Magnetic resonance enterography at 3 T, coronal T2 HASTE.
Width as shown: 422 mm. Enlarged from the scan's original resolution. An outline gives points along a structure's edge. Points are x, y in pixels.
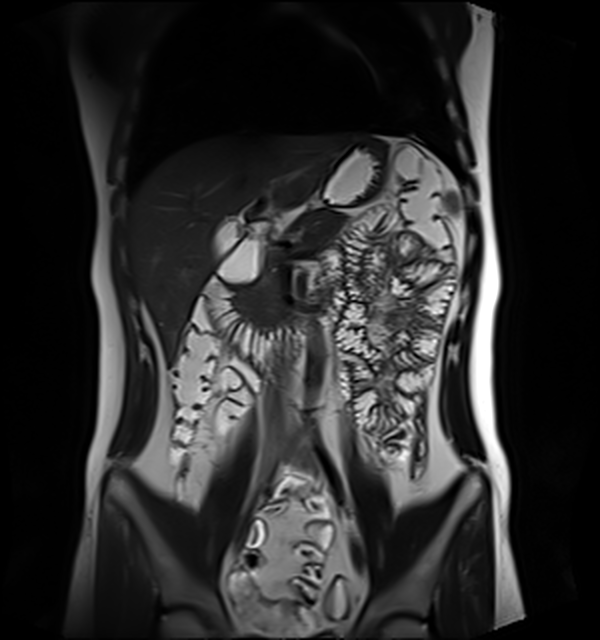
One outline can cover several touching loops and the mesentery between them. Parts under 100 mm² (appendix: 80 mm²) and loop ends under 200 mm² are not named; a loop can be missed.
Seen on this image: the stomach to the left of the midline, the duodenum on both sides of the midline, the small intestine (jejunum and ileum) on both sides of the midline, the appendix to the right of the midline, the ascending colon to the right of the midline, the transverse colon to the left of the midline, the descending colon to the left of the midline and the sigmoid colon to the left of the midline.
{"stomach": "outline (372, 138) (383, 140) (389, 148) (387, 179) (381, 191) (377, 197) (357, 207) (328, 207) (320, 199) (320, 188) (326, 176) (352, 146)", "duodenum": "outline (254, 222) (259, 226) (257, 237) (263, 248) (263, 273) (253, 285) (235, 286) (233, 305) (262, 328) (312, 317) (314, 306) (310, 294) (322, 269) (318, 256) (336, 238) (349, 232) (349, 241) (343, 246) (341, 278) (345, 303) (339, 310) (335, 325) (324, 329) (314, 323) (303, 338) (297, 357) (293, 361) (278, 361) (267, 375) (260, 375) (226, 347) (212, 327) (204, 301) (204, 290) (216, 264)", "small intestine (jejunum and ileum)": "outline (232, 358) (249, 364) (263, 376) (263, 385) (245, 415) (225, 435) (220, 435) (214, 427) (216, 404) (224, 397) (218, 383) (218, 374); outline (286, 474) (305, 478) (309, 489) (325, 498) (335, 526) (335, 537) (323, 562) (323, 583) (313, 606) (317, 625) (301, 639) (276, 639) (246, 625) (234, 611) (226, 589) (226, 576) (236, 561) (246, 530) (259, 516) (267, 524) (267, 539) (259, 548) (265, 556) (265, 563) (253, 574) (253, 581) (268, 600) (293, 600) (296, 597) (288, 587) (288, 580) (300, 573) (302, 562) (292, 553) (292, 546) (300, 540) (310, 539) (304, 526) (316, 516) (302, 505) (297, 495) (289, 496) (287, 507) (281, 513) (260, 511) (274, 486); outline (376, 204) (395, 210) (403, 227) (415, 234) (438, 262) (457, 274) (455, 293) (439, 336) (433, 381) (427, 386) (427, 391) (419, 392) (419, 405) (413, 416) (415, 437) (411, 444) (411, 459) (393, 465) (380, 463) (378, 456) (364, 443) (362, 432) (346, 409) (346, 400) (340, 393) (336, 377) (338, 354) (332, 339) (332, 328) (338, 323) (342, 306) (346, 303) (342, 285) (344, 246) (350, 241) (350, 232) (346, 230) (366, 208), not counting the area inside outline (372, 320) (379, 320) (387, 332) (379, 343) (374, 343) (368, 335) (368, 324)", "appendix": "outline (184, 466) (187, 468) (187, 473) (183, 478) (183, 497) (180, 501) (180, 498) (178, 497) (178, 476)", "ascending colon": "outline (200, 294) (219, 342) (219, 355) (211, 378) (211, 397) (203, 406) (195, 437) (187, 448) (189, 459) (180, 465) (168, 459) (170, 428) (174, 423) (168, 372) (176, 363) (182, 330) (192, 304)", "transverse colon": "outline (404, 142) (417, 146) (423, 152) (423, 157) (417, 166) (417, 175) (409, 181) (398, 183) (392, 158) (398, 146)", "descending colon": "outline (424, 154) (435, 160) (443, 176) (441, 215) (453, 238) (455, 269) (438, 261) (420, 238) (406, 229) (396, 209) (396, 192) (400, 184) (418, 175); outline (420, 392) (427, 392) (427, 459) (425, 463) (414, 463) (414, 416) (420, 405)", "sigmoid colon": "outline (336, 574) (345, 576) (347, 580) (351, 611) (343, 621) (328, 621) (322, 604) (326, 588)"}